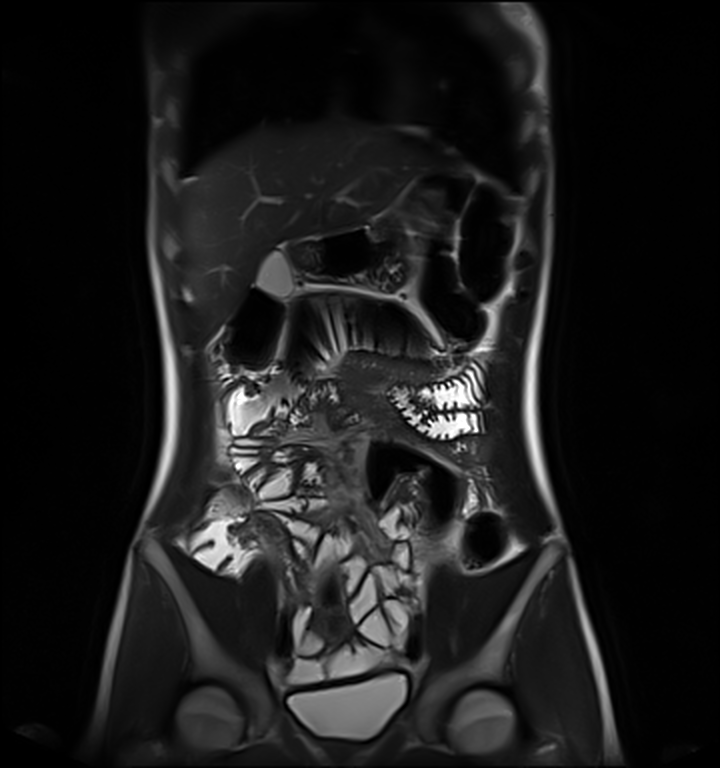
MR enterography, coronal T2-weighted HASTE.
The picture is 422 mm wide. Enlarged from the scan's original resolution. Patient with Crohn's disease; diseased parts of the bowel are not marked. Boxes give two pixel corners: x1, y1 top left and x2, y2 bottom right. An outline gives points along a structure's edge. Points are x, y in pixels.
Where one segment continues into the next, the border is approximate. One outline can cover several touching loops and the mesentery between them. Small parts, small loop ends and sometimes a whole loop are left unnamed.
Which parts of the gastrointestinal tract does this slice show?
Seen on this image: the stomach on both sides, the small intestine on both sides, the cecum on the right side, the ascending colon on the right side, the transverse colon on both sides, the descending colon on the left side and the sigmoid colon.
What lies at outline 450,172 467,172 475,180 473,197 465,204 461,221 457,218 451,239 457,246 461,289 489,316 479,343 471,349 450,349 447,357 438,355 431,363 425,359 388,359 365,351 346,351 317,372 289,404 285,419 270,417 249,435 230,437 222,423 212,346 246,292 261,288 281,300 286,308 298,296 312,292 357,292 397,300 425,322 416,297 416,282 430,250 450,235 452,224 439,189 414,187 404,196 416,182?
Transverse colon.
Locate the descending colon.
Box x1=458 y1=184 x2=513 y2=307.
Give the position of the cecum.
Box x1=186 y1=522 x2=261 y2=577.
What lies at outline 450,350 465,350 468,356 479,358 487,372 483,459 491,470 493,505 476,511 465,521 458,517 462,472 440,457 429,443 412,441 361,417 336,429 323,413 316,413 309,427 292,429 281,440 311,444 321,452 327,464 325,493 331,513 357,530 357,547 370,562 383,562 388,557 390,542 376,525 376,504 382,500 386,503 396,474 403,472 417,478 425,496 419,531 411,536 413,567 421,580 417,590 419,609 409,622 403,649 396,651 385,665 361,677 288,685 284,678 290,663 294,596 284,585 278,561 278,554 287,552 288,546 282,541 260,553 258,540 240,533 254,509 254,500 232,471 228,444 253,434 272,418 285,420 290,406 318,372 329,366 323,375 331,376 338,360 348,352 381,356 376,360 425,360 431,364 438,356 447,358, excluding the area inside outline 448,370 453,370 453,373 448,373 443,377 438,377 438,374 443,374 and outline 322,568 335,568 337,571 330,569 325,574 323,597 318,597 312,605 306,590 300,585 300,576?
Small intestine.
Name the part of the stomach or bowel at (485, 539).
Sigmoid colon.
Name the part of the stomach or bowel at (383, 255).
Stomach.